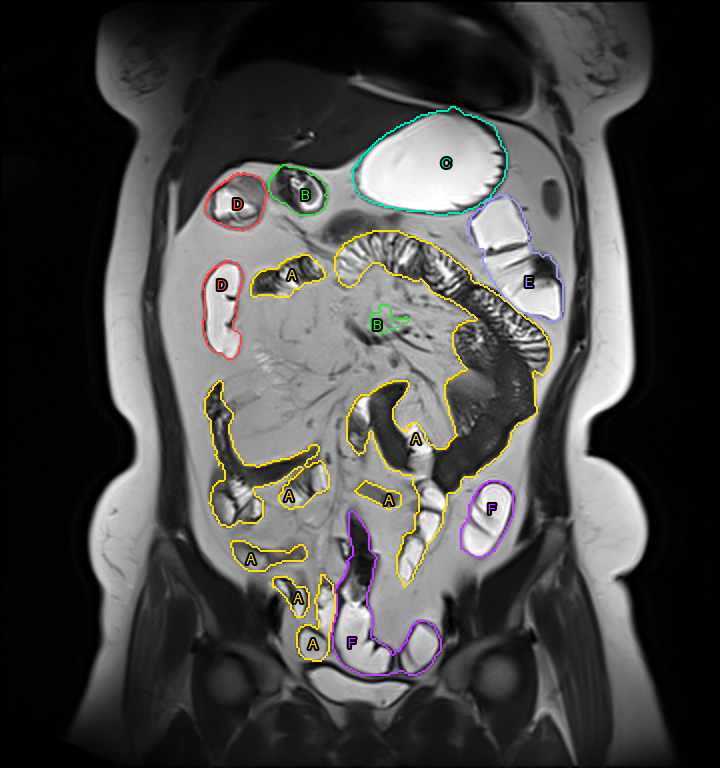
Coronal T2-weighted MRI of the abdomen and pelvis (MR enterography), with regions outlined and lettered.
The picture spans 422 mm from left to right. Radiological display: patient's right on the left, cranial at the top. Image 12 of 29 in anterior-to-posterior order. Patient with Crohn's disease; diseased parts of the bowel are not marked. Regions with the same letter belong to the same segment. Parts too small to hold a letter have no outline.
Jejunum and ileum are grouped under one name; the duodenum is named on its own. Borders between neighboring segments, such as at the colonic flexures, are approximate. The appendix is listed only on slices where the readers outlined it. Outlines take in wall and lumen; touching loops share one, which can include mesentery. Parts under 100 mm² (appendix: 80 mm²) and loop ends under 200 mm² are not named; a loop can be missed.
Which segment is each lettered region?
A: jejunum/ileum
B: duodenum
C: stomach
D: transverse colon
E: descending colon
F: sigmoid colon